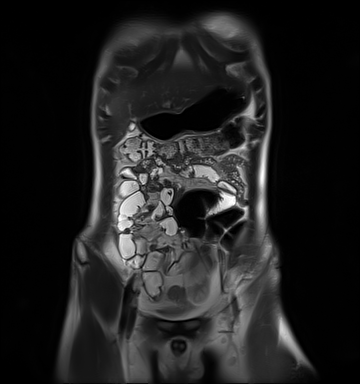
Magnetic resonance enterography at 3 T, coronal T2 HASTE.
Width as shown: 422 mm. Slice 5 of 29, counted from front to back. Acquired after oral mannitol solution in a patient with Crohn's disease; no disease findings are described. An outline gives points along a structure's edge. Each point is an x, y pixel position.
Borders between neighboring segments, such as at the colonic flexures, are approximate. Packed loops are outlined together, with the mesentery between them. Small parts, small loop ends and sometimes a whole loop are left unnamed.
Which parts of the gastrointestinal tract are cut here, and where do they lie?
This slice shows the stomach on both sides, the small intestine on both sides, the transverse colon on both sides and the sigmoid colon.
Stomach: outline (234, 81) (241, 82) (248, 90) (250, 96) (249, 103) (243, 111) (225, 121) (215, 130) (185, 133) (163, 140) (146, 134) (138, 127) (136, 120) (139, 117) (144, 117) (149, 113) (162, 109) (181, 111) (204, 97) (214, 88) (226, 86).
The small intestine lies in 2 separate regions: outline (189, 153) (204, 157) (212, 156) (217, 159) (229, 154) (241, 157) (244, 160) (241, 177) (244, 182) (244, 196) (247, 202) (245, 205) (237, 204) (236, 206) (210, 213) (210, 210) (216, 205) (220, 197) (217, 193) (216, 184) (204, 177) (186, 178) (171, 171) (167, 167) (165, 169) (165, 176) (174, 183) (179, 183) (183, 188) (182, 194) (177, 198) (174, 205) (173, 217) (176, 220) (178, 228) (200, 245) (200, 258) (194, 265) (178, 273) (165, 274) (161, 269) (163, 279) (162, 293) (159, 300) (153, 301) (143, 287) (141, 270) (130, 267) (120, 256) (116, 247) (116, 216) (122, 200) (118, 194) (118, 188) (122, 181) (120, 171) (124, 167) (133, 167) (141, 161) (154, 156) (169, 160) (175, 156), excluding the area inside outline (149, 222) (155, 222) (163, 233) (169, 237) (177, 234) (180, 235) (180, 247) (182, 249) (182, 252) (177, 257) (172, 246) (168, 244) (158, 246) (157, 239) (152, 235) (152, 227); outline (205, 280) (208, 283) (208, 293) (206, 297) (200, 302) (192, 304) (186, 309) (181, 309) (167, 297) (166, 294) (168, 289) (174, 285) (187, 289) (201, 284).
The transverse colon occupies outline (238, 117) (243, 118) (242, 133) (244, 141) (239, 146) (231, 148) (221, 154) (204, 156) (193, 151) (188, 151) (183, 154) (177, 153) (170, 158) (154, 155) (138, 162) (125, 162) (120, 158) (118, 147) (129, 137) (140, 136) (144, 140) (151, 139) (159, 144) (167, 145) (188, 136) (210, 135).
Sigmoid colon, 2 separate parts: outline (193, 188) (212, 191) (219, 196) (207, 212) (202, 214) (207, 217) (233, 207) (242, 209) (242, 214) (233, 222) (246, 222) (243, 224) (242, 231) (237, 234) (237, 240) (231, 247) (226, 248) (219, 242) (209, 244) (204, 240) (198, 240) (189, 236) (186, 232) (179, 228) (177, 220) (174, 217) (174, 210) (182, 195), excluding the area inside outline (232, 223) (233, 223) (233, 224) (232, 225) (232, 227) (231, 227) (230, 229) (229, 230) (228, 230) (227, 231) (226, 231) (223, 234) (223, 233) (224, 232) (224, 230) (225, 229) (225, 228) (226, 228) (230, 224) (231, 224); outline (203, 244) (207, 245) (209, 249) (207, 256) (211, 261) (210, 269) (207, 268) (203, 258) (201, 257) (201, 245).